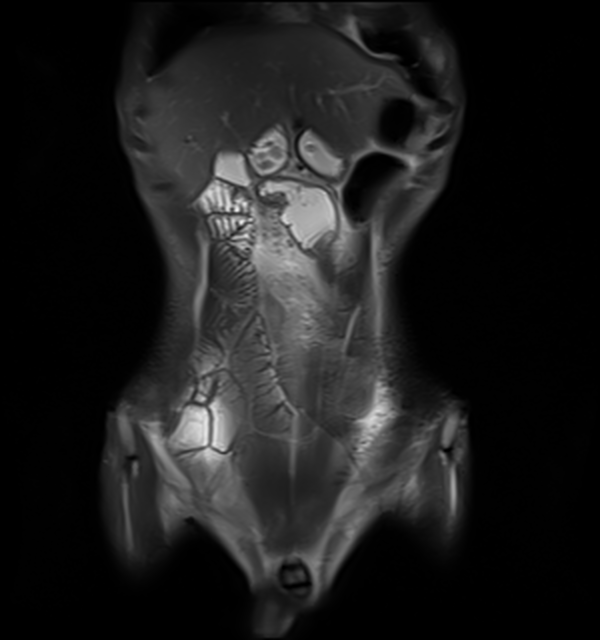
Magnetic resonance enterography at 3 T, coronal T2 HASTE.
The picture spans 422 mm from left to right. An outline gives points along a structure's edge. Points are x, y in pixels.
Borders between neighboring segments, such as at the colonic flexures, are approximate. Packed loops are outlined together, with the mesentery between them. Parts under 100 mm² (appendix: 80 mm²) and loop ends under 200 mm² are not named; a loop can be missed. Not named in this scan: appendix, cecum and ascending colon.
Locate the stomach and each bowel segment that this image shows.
This slice shows the stomach on both sides of the midline, the small intestine and the transverse colon on both sides of the midline.
The stomach appears in 3 parts: outline 284,118 287,118 289,155 283,171 271,179 250,183 244,177 244,162 256,132 266,122; outline 294,118 313,124 347,156 349,167 343,172 339,183 328,183 300,163 294,151; outline 392,98 415,100 425,112 425,121 407,147 388,151 374,147 374,124 382,104.
Small intestine: outline 210,180 245,188 253,198 255,241 251,248 251,263 257,280 255,311 263,320 271,344 271,359 281,362 281,369 291,378 291,387 299,396 299,417 283,433 264,433 254,425 248,407 235,440 231,465 213,483 196,483 168,453 162,420 194,379 190,356 204,329 212,245 204,216 196,209 196,198.
The transverse colon occupies outline 370,150 399,154 409,164 409,171 373,196 369,215 359,227 351,231 344,229 342,220 339,220 339,231 333,242 335,271 329,277 322,275 317,257 310,257 298,249 282,225 278,210 264,205 253,185 238,183 242,178 251,184 271,180 280,174 293,176 323,186 337,204 344,172.